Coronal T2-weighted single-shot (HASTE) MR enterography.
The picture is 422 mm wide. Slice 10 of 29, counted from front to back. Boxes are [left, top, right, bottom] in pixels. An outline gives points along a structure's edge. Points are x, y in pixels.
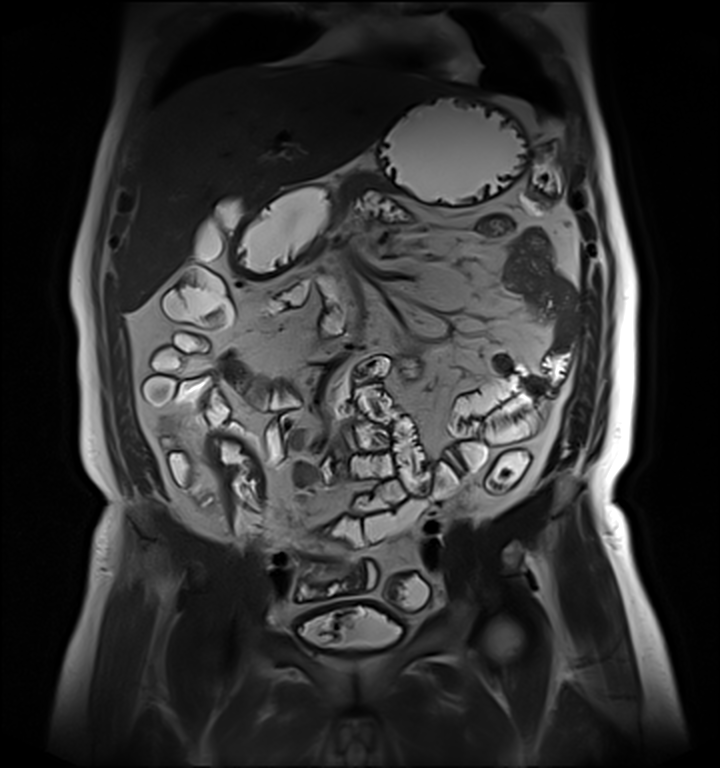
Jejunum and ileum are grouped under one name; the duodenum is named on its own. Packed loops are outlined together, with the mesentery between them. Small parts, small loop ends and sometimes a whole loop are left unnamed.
Stomach and bowel:
- Stomach: box [228, 184, 335, 279]; box [374, 92, 531, 209]
- Small bowel: outline 178,330 201,332 209,338 216,362 222,348 237,350 256,372 285,378 303,398 299,406 299,423 307,424 303,451 288,453 283,463 261,468 271,494 271,509 267,529 253,537 242,539 226,533 190,511 192,500 222,487 204,453 208,430 200,421 198,406 174,399 154,407 140,397 140,382 148,371 146,364 152,352 169,344 170,336, minus the area inside outline 222,382 252,410 273,416 261,433 252,433 242,425 228,401; outline 324,264 331,266 345,280 351,292 345,327 341,335 331,341 318,341 314,331 312,316 320,303 315,283 311,299 297,311 270,313 266,309 268,290 287,286; box [292, 550, 341, 577]; outline 490,212 511,212 518,228 532,224 545,228 551,253 581,300 581,333 573,352 573,365 567,383 549,406 545,429 529,443 488,447 487,461 475,481 455,495 444,497 441,507 433,503 424,507 417,523 401,537 365,549 350,549 341,541 316,535 312,528 318,522 350,509 350,502 340,493 346,478 342,475 335,485 330,485 318,477 305,489 296,489 294,464 298,458 319,460 326,450 344,455 340,445 342,424 332,413 332,394 340,374 347,372 358,356 381,352 397,362 402,352 411,352 425,364 425,379 416,383 402,379 394,361 387,387 395,401 415,416 425,451 439,458 444,446 452,441 444,419 450,404 456,394 481,388 494,375 494,354 507,352 519,364 535,360 550,347 552,326 530,319 523,301 498,291 502,248 514,234 480,235 474,229 474,220; box [356, 190, 417, 221]
- Cecum: outline 168,432 187,450 193,462 195,481 187,491 176,489 166,471 164,454 156,443 158,436
- Transverse colon: box [160, 262, 237, 333]; box [518, 138, 567, 217]
- Sigmoid colon: outline 360,556 369,556 381,566 381,579 371,593 346,595 319,603 290,603 300,576 313,576 320,582 341,578; box [380, 568, 433, 615]; box [482, 446, 535, 495]